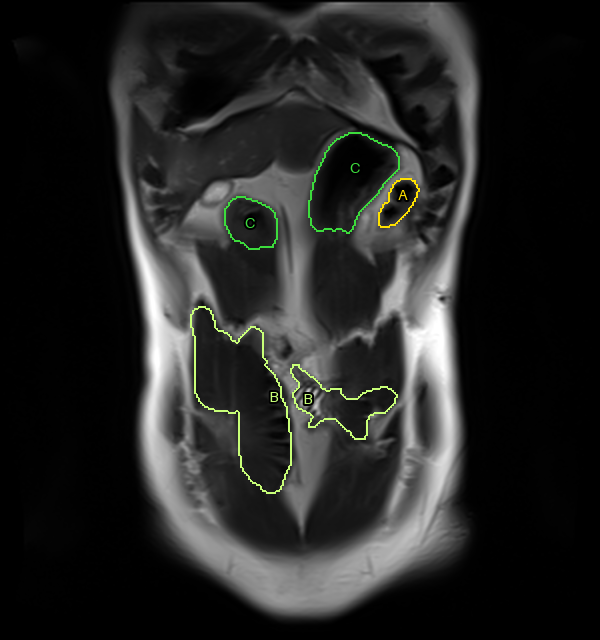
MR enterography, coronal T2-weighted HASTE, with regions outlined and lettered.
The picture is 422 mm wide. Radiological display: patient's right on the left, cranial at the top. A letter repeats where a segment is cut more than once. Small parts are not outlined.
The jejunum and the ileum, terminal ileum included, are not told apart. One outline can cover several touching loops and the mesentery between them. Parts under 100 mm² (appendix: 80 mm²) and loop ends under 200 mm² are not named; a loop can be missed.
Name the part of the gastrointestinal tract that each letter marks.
A: transverse colon
B: small intestine
C: stomach